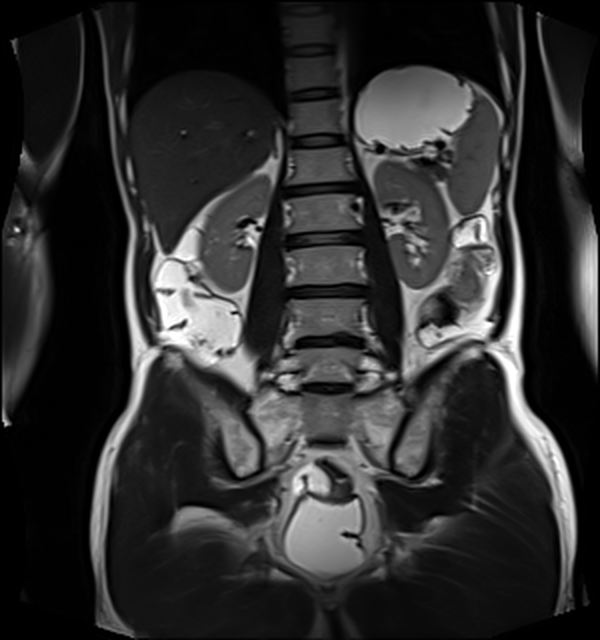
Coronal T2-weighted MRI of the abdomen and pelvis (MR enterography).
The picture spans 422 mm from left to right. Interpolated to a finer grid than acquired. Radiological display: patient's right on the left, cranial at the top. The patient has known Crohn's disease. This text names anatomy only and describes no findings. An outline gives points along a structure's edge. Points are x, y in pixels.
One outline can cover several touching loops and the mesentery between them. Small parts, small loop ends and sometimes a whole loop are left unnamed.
The slice passes through the stomach on the patient's left, the small bowel, the cecum on the patient's right, the ascending colon on the patient's right, the descending colon on the patient's left, the sigmoid colon and the rectum.
Stomach: outline 404,64 431,64 469,82 475,90 471,117 447,143 428,145 417,153 370,149 352,131 352,106 356,94 380,70.
The small bowel is seen at outline 304,464 321,464 331,474 329,497 294,493 294,472.
The cecum occupies outline 222,312 239,312 245,318 245,329 237,345 211,365 194,365 175,343 168,343 162,337 162,328 170,320 203,318.
The ascending colon is seen at outline 206,208 213,212 213,219 201,232 199,240 203,264 201,279 216,294 231,298 239,311 160,323 152,291 156,270 160,262 174,251 194,218.
The descending colon lies at outline 474,214 483,214 489,222 495,248 493,273 487,280 477,317 469,329 441,349 428,351 414,337 418,306 428,294 448,283 450,278 446,275 446,266 458,253 450,243 450,228 456,220.
The sigmoid colon occupies outline 320,456 331,456 339,460 347,468 353,487 346,489 339,497 330,497 332,474 321,463 312,463.
Rectum: outline 350,488 361,496 365,506 365,531 361,536 367,552 365,563 357,571 333,581 320,581 292,567 280,555 280,534 294,500 302,494 314,498 339,498.